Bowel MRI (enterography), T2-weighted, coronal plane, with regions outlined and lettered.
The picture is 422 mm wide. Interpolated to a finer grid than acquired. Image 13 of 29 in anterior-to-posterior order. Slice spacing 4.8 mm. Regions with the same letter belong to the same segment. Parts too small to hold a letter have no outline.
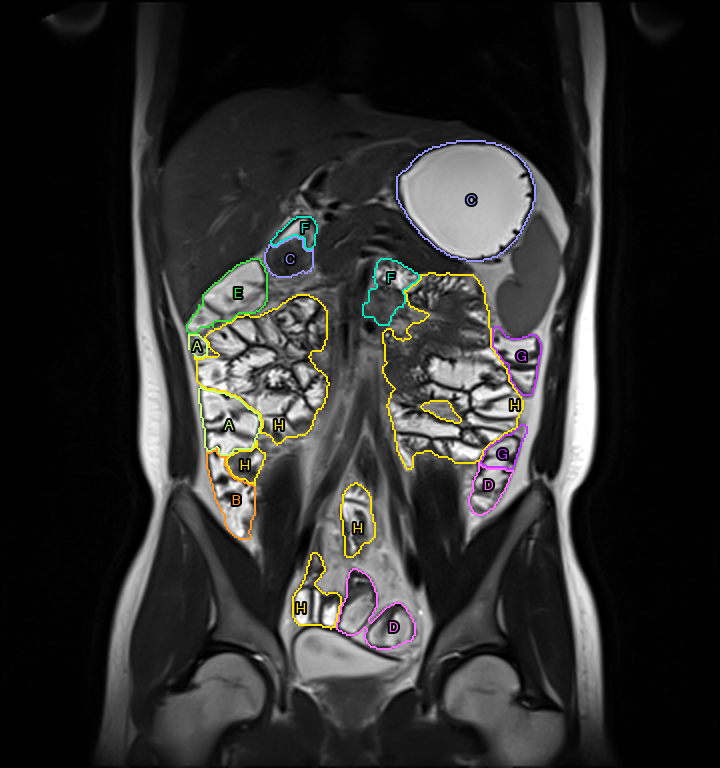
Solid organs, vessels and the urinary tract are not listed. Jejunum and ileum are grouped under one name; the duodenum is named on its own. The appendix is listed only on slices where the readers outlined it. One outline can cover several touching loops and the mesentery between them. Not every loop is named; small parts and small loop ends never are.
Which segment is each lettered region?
A: ascending colon
B: cecum
C: stomach
D: sigmoid colon
E: transverse colon
F: duodenum
G: descending colon
H: small bowel